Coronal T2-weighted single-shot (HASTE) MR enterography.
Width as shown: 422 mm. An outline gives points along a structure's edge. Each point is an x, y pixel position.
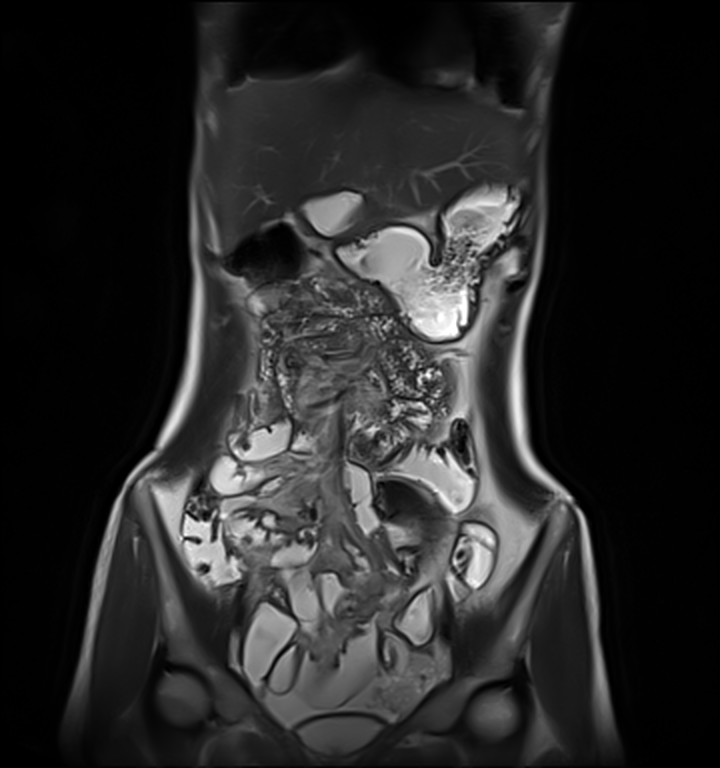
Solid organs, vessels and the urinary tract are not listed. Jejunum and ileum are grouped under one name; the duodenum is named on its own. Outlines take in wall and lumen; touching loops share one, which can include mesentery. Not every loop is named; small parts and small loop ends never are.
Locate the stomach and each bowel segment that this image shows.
This slice shows the stomach, the small intestine on both sides of the midline, the cecum on the patient's right, the ascending colon on the patient's right, the transverse colon on both sides of the midline and the sigmoid colon.
The stomach occupies outline 478,178 503,178 521,186 527,215 523,227 487,268 479,286 479,311 473,325 461,339 449,343 424,343 412,335 400,319 394,300 344,271 330,253 330,242 304,233 294,215 296,206 308,196 349,188 359,192 365,202 365,219 353,228 354,232 365,232 386,222 411,222 435,242 438,210.
Small intestine: outline 314,274 321,274 334,284 381,290 405,329 430,354 451,360 457,380 451,413 435,433 418,433 411,451 399,463 376,471 377,475 371,478 375,492 371,507 381,516 389,543 397,548 395,555 401,562 403,577 411,582 411,599 405,607 376,611 373,619 380,628 401,634 413,648 413,659 401,675 376,675 347,701 327,709 293,693 274,695 266,689 270,666 298,631 298,624 285,609 274,609 265,599 254,609 264,597 260,572 271,568 278,580 282,574 272,565 271,547 240,551 234,543 220,519 220,494 210,489 212,472 208,469 224,449 224,438 236,413 236,400 258,385 256,320 246,307 248,296 264,280 305,280, minus the area inside outline 366,340 377,344 377,353 365,370 365,377 379,388 383,403 375,411 361,407 339,410 337,417 343,434 339,477 355,529 383,557 379,564 381,571 372,573 374,562 354,541 350,528 343,521 333,526 339,536 339,545 351,564 349,575 358,582 365,580 352,591 350,584 335,569 306,571 322,541 322,522 311,501 303,506 307,523 290,533 280,527 282,516 277,511 258,507 254,500 277,494 286,483 286,478 279,473 268,475 262,469 264,462 282,454 289,454 296,462 307,462 320,449 318,434 296,415 296,390 308,360 316,354 324,360 355,358 364,349, outline 270,406 279,406 281,413 267,421 260,421 262,410 and outline 324,618 349,622 351,626 341,647 331,657 322,657 296,641 300,632 315,632.
The cecum occupies outline 262,600 274,610 285,610 297,624 297,631 269,666 265,691 254,695 242,673 242,628.
The ascending colon occupies outline 202,468 211,472 209,489 219,494 219,519 249,562 249,577 231,591 210,593 201,581 184,573 178,514.
The transverse colon lies in 2 separate regions: outline 276,222 289,224 305,246 303,279 270,277 252,293 251,287 226,269 226,258 242,236; outline 456,418 461,418 473,430 479,489 471,507 463,515 448,515 436,505 436,498 427,489 409,477 380,477 376,472 399,464 418,440 430,446 441,446 446,440 451,440 450,430.
The sigmoid colon appears in 2 parts: outline 374,476 409,478 435,498 435,505 449,520 445,541 425,554 417,564 419,571 413,581 404,577 396,550 418,541 418,526 388,521 372,507 376,493 372,487; outline 472,520 487,526 499,538 495,571 465,601 446,601 437,610 435,641 414,653 412,644 401,633 384,628 396,610 405,608 420,588 442,581 458,524.